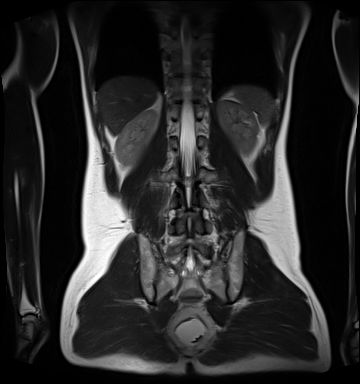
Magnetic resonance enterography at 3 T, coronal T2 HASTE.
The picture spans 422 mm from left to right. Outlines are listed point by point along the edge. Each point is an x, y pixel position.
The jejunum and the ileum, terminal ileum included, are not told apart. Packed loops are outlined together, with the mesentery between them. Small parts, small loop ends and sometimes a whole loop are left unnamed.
Seen on this image: the rectum.
Rectum: outline 193,315 198,315 203,320 207,326 207,332 193,346 186,347 177,340 173,331 179,322.